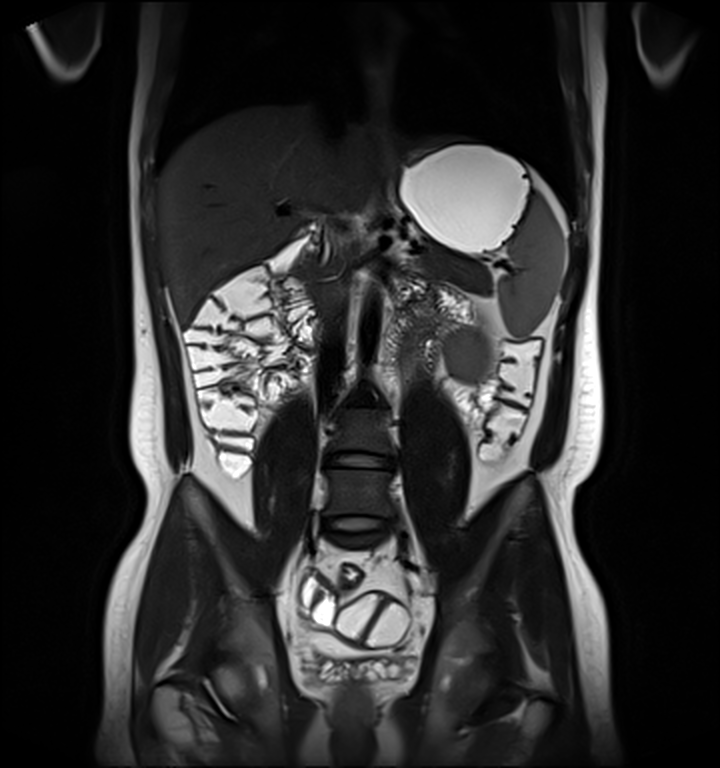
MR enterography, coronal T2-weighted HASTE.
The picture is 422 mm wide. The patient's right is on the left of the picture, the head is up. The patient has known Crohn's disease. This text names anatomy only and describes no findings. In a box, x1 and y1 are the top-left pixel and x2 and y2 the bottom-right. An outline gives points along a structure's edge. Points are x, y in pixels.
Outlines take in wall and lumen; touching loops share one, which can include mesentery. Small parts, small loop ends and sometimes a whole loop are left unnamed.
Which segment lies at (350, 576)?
Sigmoid colon.
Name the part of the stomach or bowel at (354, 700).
Rectum.
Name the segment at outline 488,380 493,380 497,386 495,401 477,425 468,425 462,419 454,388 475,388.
Jejunum/ileum.
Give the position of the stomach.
Box x1=394 y1=142 x2=533 y2=255.
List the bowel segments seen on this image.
The slice passes through the stomach on the patient's left, the duodenum on the patient's right, the jejunum/ileum on both sides of the midline, the ascending colon on the patient's right, the descending colon on the patient's left, the sigmoid colon and the rectum.